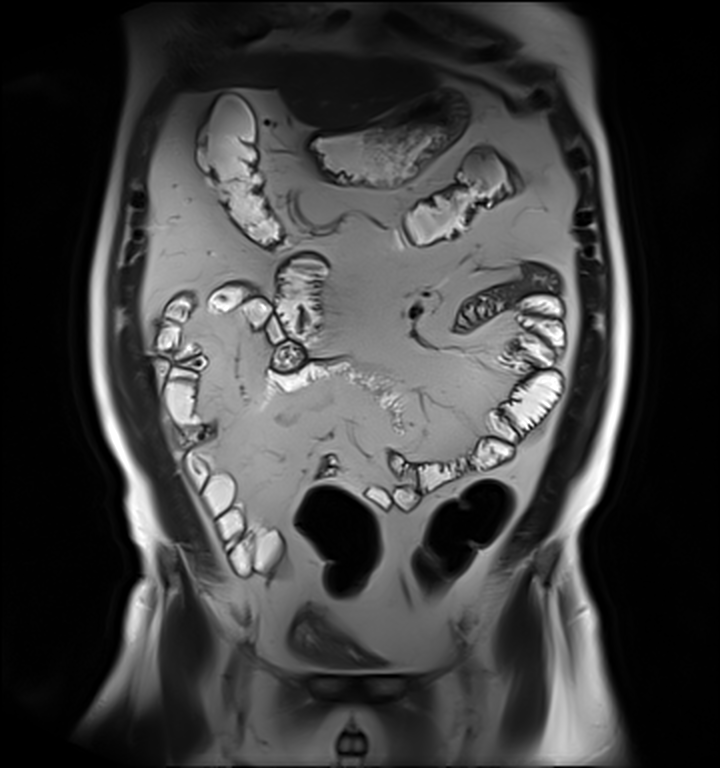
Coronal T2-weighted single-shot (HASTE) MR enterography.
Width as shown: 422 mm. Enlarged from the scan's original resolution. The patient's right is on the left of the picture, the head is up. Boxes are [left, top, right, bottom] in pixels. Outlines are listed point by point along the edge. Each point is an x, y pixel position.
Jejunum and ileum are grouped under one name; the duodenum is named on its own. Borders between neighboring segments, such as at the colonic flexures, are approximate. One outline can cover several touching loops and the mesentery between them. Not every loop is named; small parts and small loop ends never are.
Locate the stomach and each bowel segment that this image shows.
The slice passes through the stomach, the small intestine (jejunum and ileum) on both sides of the midline, the transverse colon on both sides of the midline and the sigmoid colon on both sides of the midline.
Stomach: outline 436,88 453,88 469,98 469,125 445,155 395,189 336,187 320,175 302,147 302,142 318,130 331,132 377,122 407,106 416,94.
The small intestine (jejunum and ileum) appears in 4 parts: outline 184,288 191,288 199,299 197,313 183,329 188,338 203,346 209,360 195,399 201,415 206,420 213,416 217,422 215,437 193,451 207,460 212,470 225,470 235,478 237,499 247,508 243,521 248,532 281,530 291,556 291,573 285,579 270,579 259,573 244,579 232,573 218,539 220,534 184,473 182,462 190,450 180,447 172,437 172,422 152,367 160,306; outline 310,250 327,258 329,271 319,288 321,333 307,351 312,356 347,354 352,362 377,372 401,404 403,431 394,425 390,406 372,399 349,373 291,393 270,391 262,381 270,355 268,338 254,333 243,319 218,315 206,307 208,292 230,278 243,278 256,290 275,298 276,266 294,252; box [312, 452, 343, 481]; outline 528,258 551,264 565,278 567,343 565,359 559,366 563,372 563,395 547,419 523,438 523,445 509,463 504,461 497,469 474,471 448,481 433,493 426,493 409,513 395,505 387,511 376,507 362,495 364,488 381,484 391,490 398,483 394,472 386,467 382,453 386,446 403,452 410,462 453,462 478,445 478,438 484,433 482,414 516,385 518,374 500,363 498,352 514,341 520,327 514,321 518,310 510,307 474,327 471,333 452,335 452,320 460,300 488,286 515,280 520,275 518,266.
Transverse colon, 2 separate parts: outline 218,92 241,94 255,112 263,193 279,223 295,240 287,253 264,251 244,237 232,225 220,205 220,196 194,163 196,130 206,106; outline 482,140 487,140 519,170 523,176 519,191 497,205 476,211 467,233 464,231 457,239 398,251 394,243 398,218 418,196 453,184 464,152.
Sigmoid colon, 2 separate parts: box [294, 482, 383, 599]; outline 476,478 501,478 515,490 511,523 489,547 479,550 443,599 426,599 414,581 412,550 424,541 432,510 446,500 459,498.